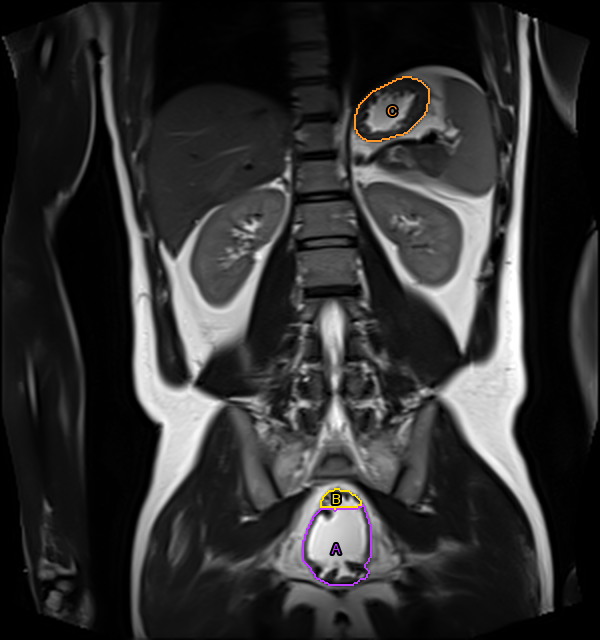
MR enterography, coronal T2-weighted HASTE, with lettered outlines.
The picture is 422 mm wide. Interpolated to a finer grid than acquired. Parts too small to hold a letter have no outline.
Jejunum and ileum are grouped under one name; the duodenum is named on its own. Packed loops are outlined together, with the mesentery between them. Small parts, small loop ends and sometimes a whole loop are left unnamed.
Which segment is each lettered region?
A: rectum
B: sigmoid colon
C: stomach